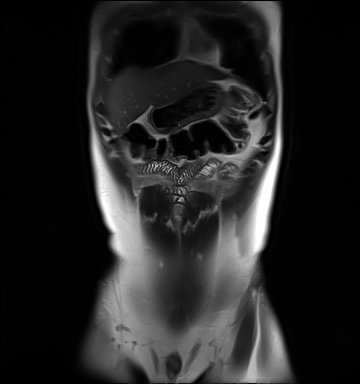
Coronal T2-weighted MRI of the abdomen and pelvis (MR enterography): 5 images, anterior to posterior.
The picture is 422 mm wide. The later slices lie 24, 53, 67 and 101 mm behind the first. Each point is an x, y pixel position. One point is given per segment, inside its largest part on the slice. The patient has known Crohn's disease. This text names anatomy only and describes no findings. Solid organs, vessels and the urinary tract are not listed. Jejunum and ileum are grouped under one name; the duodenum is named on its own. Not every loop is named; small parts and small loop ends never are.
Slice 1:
Stomach (203, 103), small intestine (205, 171), transverse colon (231, 136).
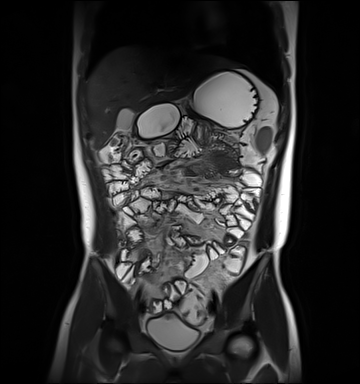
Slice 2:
Stomach (228, 98), small intestine (258, 180), cecum (121, 242), transverse colon (113, 152), descending colon (246, 147), sigmoid colon (193, 305).
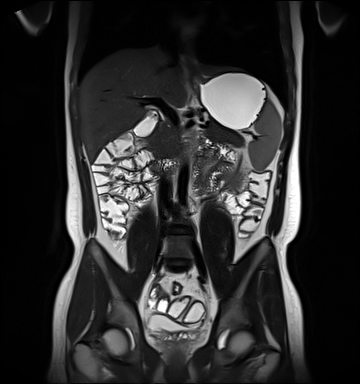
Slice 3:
Stomach (234, 99), duodenum (168, 165), small intestine (242, 199), cecum (118, 238), ascending colon (113, 209), transverse colon (122, 146), descending colon (259, 186), sigmoid colon (196, 310).
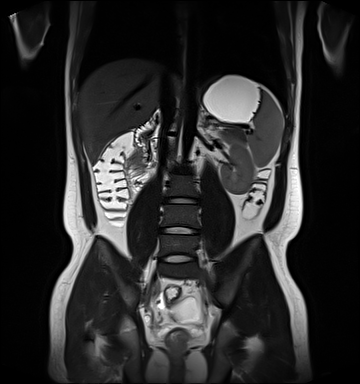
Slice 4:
Stomach (233, 99), duodenum (146, 136), small intestine (144, 177), ascending colon (113, 193), descending colon (252, 206), sigmoid colon (186, 311), rectum (180, 336).
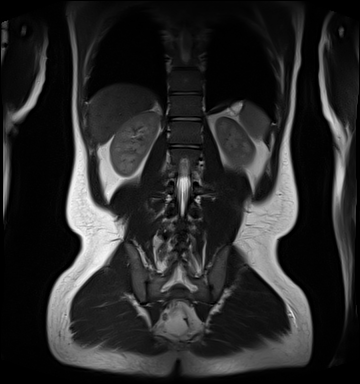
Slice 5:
Stomach (233, 110), rectum (176, 324).
Summary: stomach on slices 1, 2, 3, 4 and 5; duodenum on slices 3 and 4; small intestine on slices 1, 2, 3 and 4; cecum on slices 2 and 3; ascending colon on slices 3 and 4; transverse colon on slices 1, 2 and 3; descending colon on slices 2, 3 and 4; sigmoid colon on slices 2, 3 and 4; rectum on slices 4 and 5.